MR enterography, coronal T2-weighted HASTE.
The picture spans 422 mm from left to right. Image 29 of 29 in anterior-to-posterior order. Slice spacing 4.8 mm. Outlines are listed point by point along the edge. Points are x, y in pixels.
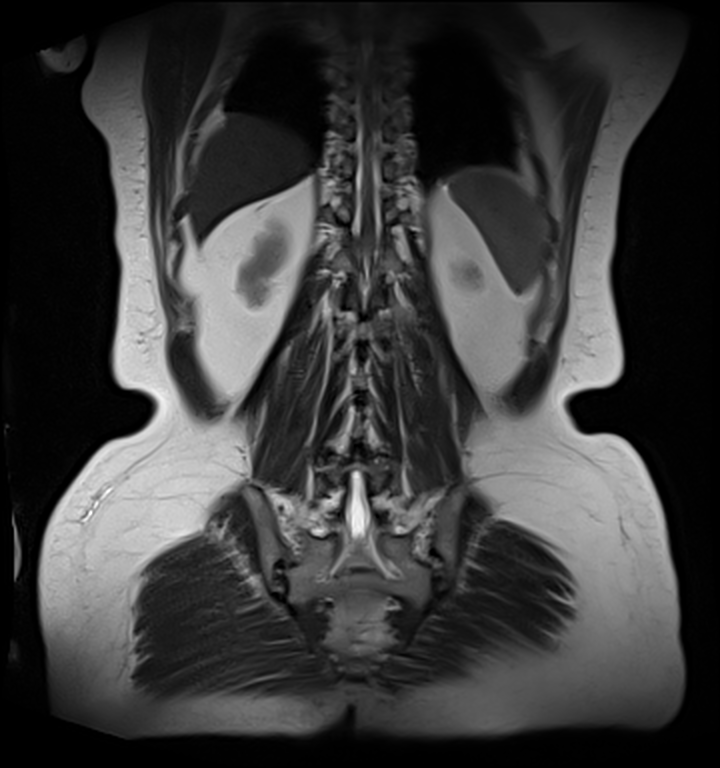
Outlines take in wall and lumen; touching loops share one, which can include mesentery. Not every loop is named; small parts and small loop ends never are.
Gastrointestinal tract on this slice:
- Rectum: outline 360,620 383,622 391,632 391,641 373,651 352,649 350,640